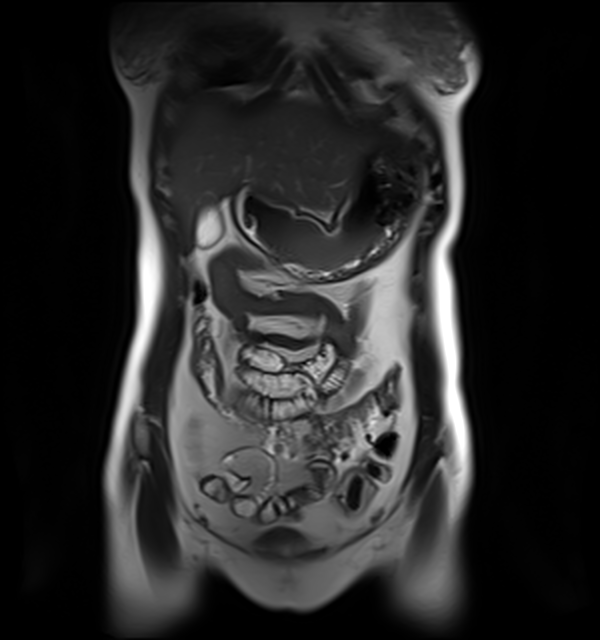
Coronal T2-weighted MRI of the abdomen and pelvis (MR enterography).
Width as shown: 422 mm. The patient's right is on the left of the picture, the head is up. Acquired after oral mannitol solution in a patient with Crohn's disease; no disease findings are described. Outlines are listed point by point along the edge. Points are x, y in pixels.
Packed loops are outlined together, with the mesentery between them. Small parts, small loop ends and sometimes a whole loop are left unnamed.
Seen on this image: the stomach on both sides, the small intestine on both sides, the transverse colon on both sides and the sigmoid colon on the left side.
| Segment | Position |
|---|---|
| stomach | outline 374,154 385,154 394,160 419,156 425,164 425,191 421,205 411,214 401,239 389,255 365,271 333,283 308,283 292,277 236,229 230,213 230,200 248,184 267,188 298,210 329,224 334,212 348,197 362,166 |
| small intestine | outline 228,452 237,454 231,469 240,476 251,478 251,483 243,492 250,496 262,491 268,477 270,460 275,462 277,476 271,490 274,494 285,494 296,486 312,481 312,474 306,467 310,454 335,464 337,479 335,485 319,501 312,501 301,508 299,519 280,517 273,523 262,525 234,515 227,501 218,503 204,495 198,487 200,478 208,474 224,475 222,458; outline 226,248 247,250 261,260 261,269 237,270 239,283 252,294 263,296 276,290 315,292 331,300 344,318 356,298 365,300 365,327 357,336 359,349 351,360 351,367 363,372 359,389 350,391 344,385 327,398 323,407 275,425 250,419 234,409 226,397 226,390 244,387 234,373 240,342 230,337 232,324 212,301 212,284 208,275 210,258, minus the area inside outline 248,316 295,316 308,320 325,318 325,325 319,336 317,351 311,357 301,361 288,361 274,348 297,352 313,346 318,341 318,336 294,337 279,331 264,333 250,329 |
| transverse colon | outline 196,280 201,280 207,288 207,297 201,302 201,309 211,318 209,331 223,368 225,397 238,414 274,426 291,422 294,418 310,412 333,414 357,402 368,390 379,386 388,375 388,370 397,366 401,371 397,374 399,407 395,410 395,423 380,433 357,461 344,461 336,465 313,453 306,459 308,448 304,445 302,436 308,426 298,421 293,426 295,457 276,457 275,461 270,459 260,447 264,430 239,417 224,417 218,413 206,401 190,371 192,324 198,317 198,310 192,303 192,288 |
| sigmoid colon | outline 384,432 399,434 395,455 387,462 391,466 391,479 377,486 375,495 363,511 346,515 334,497 340,482 346,470 355,468 362,458 372,455 372,444 |